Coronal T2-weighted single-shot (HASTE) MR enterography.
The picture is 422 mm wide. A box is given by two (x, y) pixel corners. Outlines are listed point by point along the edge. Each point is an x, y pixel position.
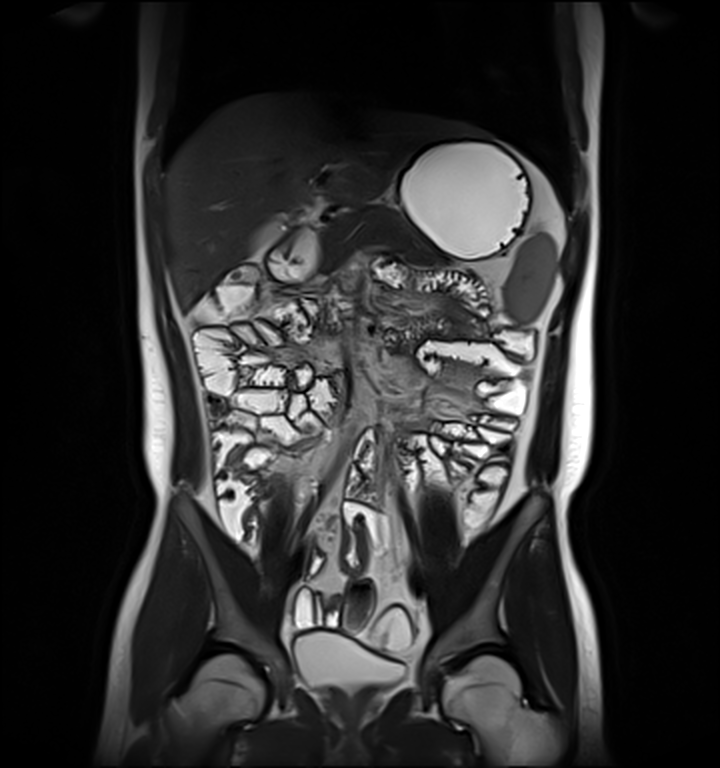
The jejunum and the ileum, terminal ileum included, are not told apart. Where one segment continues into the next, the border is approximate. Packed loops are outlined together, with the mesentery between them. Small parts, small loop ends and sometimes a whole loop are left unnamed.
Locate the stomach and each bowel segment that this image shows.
Seen on this image: the stomach on both sides of the midline, the duodenum, the small bowel on both sides of the midline, the cecum to the right of the midline, the ascending colon to the right of the midline, the transverse colon to the right of the midline, the descending colon to the left of the midline and the sigmoid colon.
The stomach appears in 2 parts: box (264, 222)-(321, 287); box (394, 138)-(533, 261).
The duodenum occupies box (368, 256)-(413, 291).
The small bowel appears in 5 parts: outline (330, 284) (339, 288) (342, 298) (349, 296) (353, 302) (353, 315) (347, 325) (335, 335) (316, 333) (307, 343) (288, 341) (281, 347) (272, 347) (269, 355) (276, 364) (288, 368) (309, 362) (316, 374) (339, 376) (339, 401) (327, 422) (333, 439) (305, 459) (277, 458) (279, 465) (271, 475) (281, 474) (283, 479) (261, 502) (259, 537) (255, 545) (248, 545) (252, 508) (260, 497) (260, 478) (232, 467) (228, 456) (236, 448) (247, 448) (256, 441) (256, 416) (234, 409) (225, 397) (198, 387) (188, 340) (200, 326) (211, 324) (213, 328) (214, 322) (247, 320) (276, 298) (299, 296) (302, 292) (321, 296); box (292, 586)-(339, 629); box (306, 548)-(327, 577); box (338, 426)-(391, 575); outline (412, 268) (459, 268) (483, 278) (493, 308) (491, 341) (521, 366) (519, 377) (529, 392) (527, 409) (513, 436) (515, 445) (500, 447) (449, 489) (420, 485) (415, 491) (408, 491) (396, 461) (394, 442) (408, 432) (425, 430) (432, 418) (469, 422) (470, 416) (483, 412) (484, 404) (472, 391) (482, 374) (477, 367) (454, 363) (455, 373) (449, 379) (434, 379) (416, 365) (411, 355) (400, 355) (386, 347) (386, 328) (393, 328) (408, 314) (423, 316) (434, 307) (431, 295) (414, 295) (410, 287) (414, 279).
The cecum occupies outline (212, 454) (227, 456) (230, 468) (259, 478) (259, 497) (251, 508) (251, 529) (241, 543) (228, 537) (216, 513).
The ascending colon occupies outline (204, 394) (221, 396) (230, 408) (255, 416) (255, 441) (247, 447) (236, 447) (227, 455) (210, 453) (208, 428) (202, 413).
The transverse colon occupies outline (244, 262) (255, 262) (263, 274) (259, 309) (247, 319) (214, 321) (213, 327) (206, 323) (190, 333) (190, 314) (196, 304) (226, 272).
Descending colon: outline (494, 286) (501, 290) (511, 327) (531, 328) (537, 332) (537, 357) (531, 363) (524, 363) (519, 357) (506, 353) (492, 341) (492, 320) (496, 315) (492, 297).
The sigmoid colon lies in 3 separate regions: box (338, 572)-(377, 635); box (368, 602)-(417, 653); outline (490, 458) (492, 462) (513, 460) (511, 477) (493, 517) (479, 529) (468, 529) (462, 523) (462, 510) (470, 490) (476, 487) (478, 470).